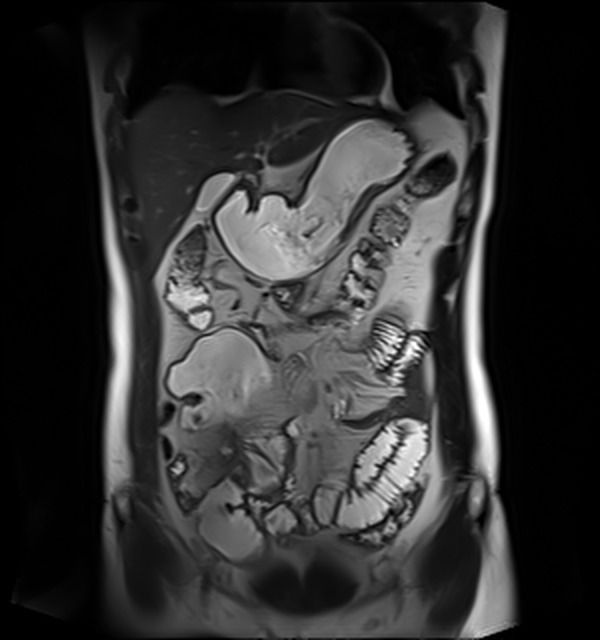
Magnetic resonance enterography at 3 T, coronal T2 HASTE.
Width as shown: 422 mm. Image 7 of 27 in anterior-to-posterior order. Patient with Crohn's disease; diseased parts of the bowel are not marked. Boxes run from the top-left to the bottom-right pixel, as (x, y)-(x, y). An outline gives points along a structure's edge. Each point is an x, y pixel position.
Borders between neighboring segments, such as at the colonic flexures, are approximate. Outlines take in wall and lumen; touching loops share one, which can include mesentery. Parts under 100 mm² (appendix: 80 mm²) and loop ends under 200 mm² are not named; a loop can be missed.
The stomach is seen at outline (360, 116) (393, 118) (415, 136) (419, 155) (407, 173) (369, 202) (345, 247) (313, 275) (295, 281) (264, 281) (242, 269) (226, 253) (214, 233) (210, 214) (218, 200) (238, 180) (259, 188) (260, 192) (277, 190) (288, 198) (295, 198) (330, 136) (348, 120).
The small intestine (jejunum and ileum) lies in 3 separate regions: outline (392, 306) (397, 306) (405, 314) (410, 330) (425, 330) (429, 334) (429, 349) (423, 358) (423, 385) (431, 402) (431, 447) (411, 480) (409, 491) (403, 492) (399, 505) (385, 519) (367, 529) (352, 529) (349, 535) (340, 537) (337, 527) (328, 527) (307, 537) (298, 537) (287, 547) (270, 539) (261, 561) (253, 565) (230, 563) (198, 535) (198, 512) (184, 515) (180, 511) (166, 477) (168, 462) (174, 454) (181, 452) (187, 458) (183, 481) (192, 492) (205, 490) (214, 479) (209, 473) (204, 473) (208, 458) (214, 455) (212, 428) (186, 431) (178, 425) (180, 406) (172, 401) (164, 387) (168, 366) (181, 360) (186, 346) (206, 330) (237, 326) (257, 340) (271, 362) (271, 377) (267, 385) (257, 395) (235, 407) (216, 407) (209, 425) (227, 422) (242, 436) (249, 436) (258, 426) (279, 428) (288, 418) (303, 416) (303, 429) (295, 440) (293, 473) (297, 487) (309, 494) (326, 476) (345, 476) (352, 467) (354, 456) (378, 429) (377, 425) (369, 429) (342, 425) (332, 419) (330, 406) (338, 398) (347, 398) (349, 417) (361, 418) (385, 408) (392, 396) (402, 393) (399, 387) (384, 385) (358, 351) (362, 340) (370, 333) (374, 316); outline (292, 282) (305, 284) (301, 305) (306, 314) (315, 314) (333, 306) (338, 310) (345, 310) (350, 318) (361, 318) (365, 315) (357, 325) (345, 329) (296, 329) (291, 335) (272, 335) (268, 331) (272, 324) (287, 324) (292, 318) (270, 297) (270, 288) (276, 284); outline (298, 350) (303, 350) (309, 356) (311, 365) (295, 381) (290, 381) (286, 379) (282, 371) (282, 360) (278, 361) (276, 354) (283, 360).
Transverse colon, 3 separate parts: box (166, 224)-(213, 329); outline (244, 324) (247, 324) (248, 326) (261, 326) (261, 329) (265, 332) (265, 335) (275, 352) (275, 355) (268, 353) (262, 347) (257, 335) (248, 335) (247, 333) (244, 333) (244, 330) (242, 329); outline (438, 152) (451, 152) (457, 162) (453, 183) (439, 195) (413, 204) (409, 229) (401, 245) (387, 250) (389, 261) (383, 266) (377, 301) (361, 317) (350, 317) (344, 306) (334, 299) (340, 293) (340, 280) (346, 275) (350, 254) (360, 238) (372, 235) (368, 226) (374, 210) (394, 196) (403, 194) (404, 184) (410, 176).
Sigmoid colon: outline (418, 474) (425, 474) (429, 478) (425, 495) (413, 517) (403, 524) (397, 535) (387, 545) (377, 549) (352, 545) (352, 530) (367, 530) (394, 515) (396, 508) (402, 503) (404, 492) (410, 491) (410, 484).